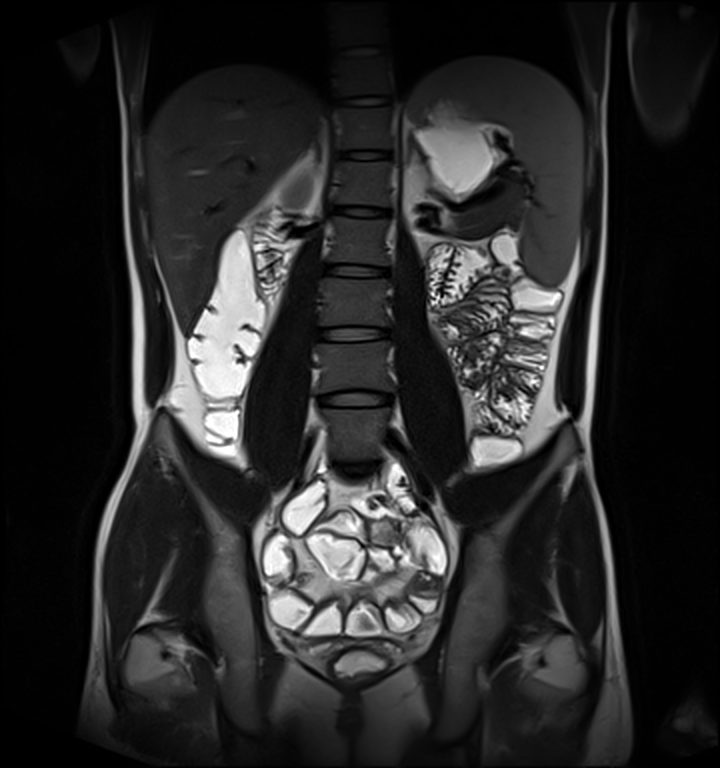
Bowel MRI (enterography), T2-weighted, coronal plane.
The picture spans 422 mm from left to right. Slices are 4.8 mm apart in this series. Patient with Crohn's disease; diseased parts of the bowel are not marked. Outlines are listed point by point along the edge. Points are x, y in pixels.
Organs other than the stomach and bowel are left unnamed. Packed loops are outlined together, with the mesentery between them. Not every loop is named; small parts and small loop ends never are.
Seen on this image: the stomach on the patient's left, the duodenum on the patient's right, the small intestine (jejunum and ileum) on both sides of the midline, the ascending colon on the patient's right, the transverse colon on the patient's right, the descending colon on the patient's left, the sigmoid colon on both sides of the midline and the rectum.
{"stomach": "outline 442,98 455,102 464,114 495,122 499,128 495,143 503,152 503,159 483,187 463,201 448,197 436,187 412,141 412,130 424,121 426,110", "duodenum": "outline 272,200 281,206 277,225 289,244 291,261 281,289 266,305 254,291 248,234 254,214 263,212", "small intestine (jejunum and ileum)": "outline 328,510 353,510 362,516 386,520 427,512 437,522 447,548 447,577 435,613 424,619 421,629 407,641 302,635 284,629 268,609 272,586 260,567 260,556 264,540 274,528 281,528 293,540 297,552 293,587 308,600 325,600 339,594 343,610 358,599 358,590 362,598 369,598 380,608 386,605 386,594 402,597 404,584 416,569 411,565 400,565 393,577 381,583 336,581 324,571 306,549 306,532; outline 436,242 477,246 489,254 493,269 504,284 512,274 523,272 532,282 551,284 563,296 563,309 551,334 539,411 519,439 480,431 470,421 474,396 460,385 446,353 446,340 428,307 426,256", "ascending colon": "outline 218,260 251,266 253,291 267,308 261,345 253,358 251,379 241,404 239,439 231,453 216,453 206,443 204,398 194,383 184,351 184,340 214,287", "transverse colon": "outline 234,230 243,230 247,234 249,265 220,259 220,246", "descending colon": "outline 502,228 509,228 517,234 519,259 523,264 509,274 505,283 498,277 488,251 490,238", "sigmoid colon": "outline 320,476 323,476 325,505 313,516 303,533 292,535 282,527 282,514 292,498; outline 394,462 401,466 401,475 415,502 415,511 411,515 400,511 401,519 362,515 354,511 350,500 374,490 381,490 394,503 394,496 388,491 390,466; outline 472,430 498,438 521,440 523,451 511,463 476,469 468,455", "rectum": "outline 338,648 375,650 389,658 389,665 379,673 338,679 326,665 326,658"}